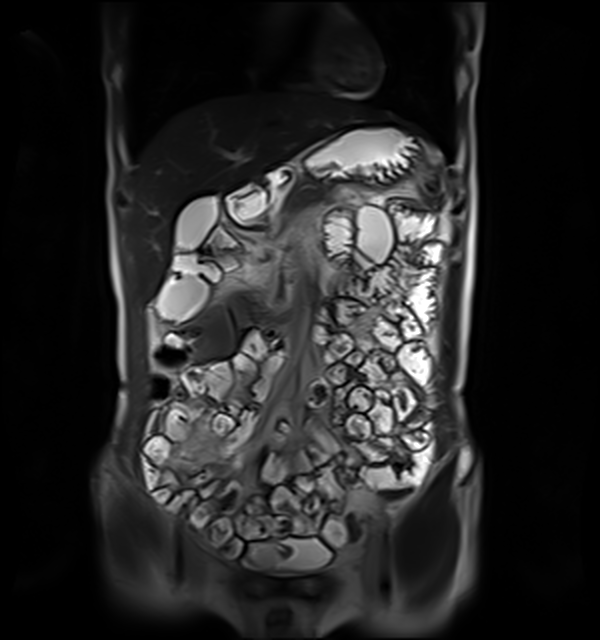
Bowel MRI (enterography), T2-weighted, coronal plane.
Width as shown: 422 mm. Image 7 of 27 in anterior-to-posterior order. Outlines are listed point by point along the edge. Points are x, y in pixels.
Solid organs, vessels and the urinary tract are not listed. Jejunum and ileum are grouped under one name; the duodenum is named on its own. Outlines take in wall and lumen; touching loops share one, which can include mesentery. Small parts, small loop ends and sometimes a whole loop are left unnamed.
Bowel segments:
- Stomach: outline 274,164 291,164 299,174 299,181 277,219 265,229 236,227 222,209 224,192 259,176; outline 372,122 401,124 419,136 423,161 413,175 391,189 376,189 363,183 318,183 302,173 300,162 310,150 352,126
- Jejunum/ileum: outline 394,196 431,204 441,220 437,237 445,242 437,280 437,319 425,336 425,343 433,356 431,381 437,400 437,459 429,460 425,479 415,485 406,483 381,491 374,491 363,483 348,487 343,513 353,541 339,549 326,545 319,537 282,537 252,541 239,557 226,559 208,543 205,531 192,529 181,515 168,513 144,491 138,465 144,420 154,406 170,399 178,374 192,362 211,364 225,360 238,351 248,334 273,328 283,336 287,357 277,371 263,368 271,391 259,408 259,423 249,441 238,447 231,457 226,457 226,442 212,433 205,423 198,421 191,426 187,439 173,448 165,465 182,478 204,466 213,466 222,478 235,478 241,485 234,508 239,508 248,496 266,491 258,481 264,448 279,452 287,469 297,472 302,467 300,452 304,444 330,427 329,407 312,411 306,405 310,382 321,376 326,367 322,350 310,339 312,310 318,302 336,293 334,280 338,275 338,264 330,261 322,251 324,214 332,208 351,210 351,259 362,270 371,270 385,264 394,253 394,232 388,213 388,202, excluding the area inside outline 372,310 377,311 371,318 367,335 361,339 356,339 348,328 358,318 369,314 and outline 236,386 239,386 241,388 241,393 236,393 234,391 234,388; outline 278,418 289,420 289,423 291,424 291,433 280,435 274,429 274,424
- Cecum: outline 154,374 165,374 166,376 169,376 169,379 171,380 171,393 169,394 169,397 166,397 165,399 162,399 161,397 159,399 148,397 148,394 146,393 146,390 150,385 148,380 150,379 150,376 153,376
- Ascending colon: outline 162,342 183,350 187,361 173,369 160,367 154,361 154,350
- Transverse colon: outline 218,224 239,240 239,249 233,252 237,267 223,274 213,290 213,303 221,304 234,292 251,290 257,294 263,311 257,323 245,332 233,355 196,363 188,359 183,349 162,341 168,326 156,319 154,300 168,275 172,254 195,248; outline 372,196 381,196 385,200 393,232 393,249 385,263 362,269 352,257 356,239 354,214 356,206; outline 424,160 437,170 441,180 443,193 439,199 445,204 441,211 418,197 416,178 418,168
- Sigmoid colon: outline 350,512 353,512 357,516 359,529 361,530 361,537 357,541 354,541 350,537 350,526 346,519 346,516; outline 408,488 415,488 415,489 407,497 404,497 403,499 396,501 395,503 392,503 391,501 384,499 383,497 378,497 378,494 382,490 393,490 394,492 403,492